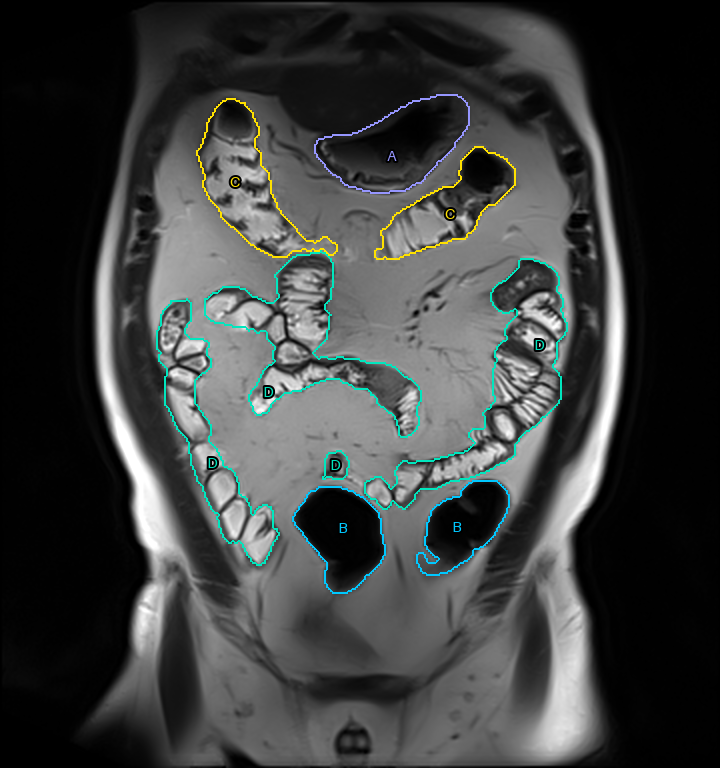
Coronal T2-weighted MRI of the abdomen and pelvis (MR enterography), with lettered outlines.
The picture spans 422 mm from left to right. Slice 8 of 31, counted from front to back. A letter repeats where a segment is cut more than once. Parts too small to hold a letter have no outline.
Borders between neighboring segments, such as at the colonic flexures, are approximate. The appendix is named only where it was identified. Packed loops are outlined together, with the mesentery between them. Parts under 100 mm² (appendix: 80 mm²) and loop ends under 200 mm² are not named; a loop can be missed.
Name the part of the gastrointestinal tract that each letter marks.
A: stomach
B: sigmoid colon
C: transverse colon
D: small intestine